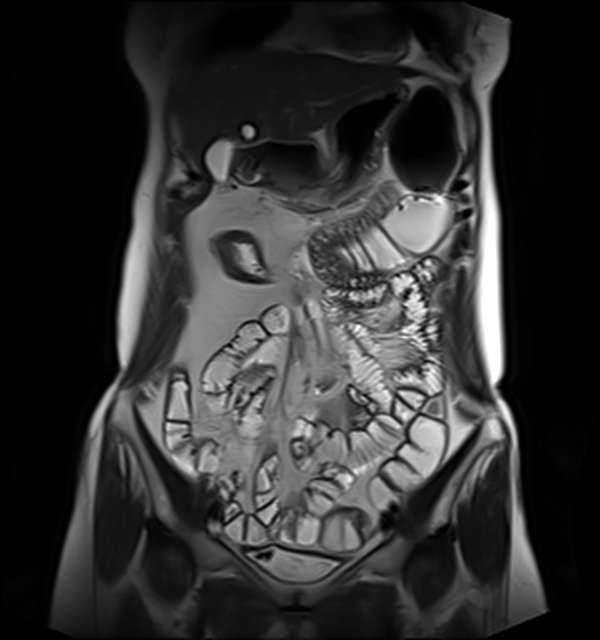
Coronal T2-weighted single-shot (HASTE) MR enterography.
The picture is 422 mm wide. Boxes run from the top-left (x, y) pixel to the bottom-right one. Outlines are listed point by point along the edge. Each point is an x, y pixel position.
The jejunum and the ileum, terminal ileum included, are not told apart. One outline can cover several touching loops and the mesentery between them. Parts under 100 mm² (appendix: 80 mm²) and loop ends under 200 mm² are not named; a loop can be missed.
This slice shows the stomach on both sides of the midline, the small bowel on both sides of the midline, the transverse colon on both sides of the midline and the sigmoid colon.
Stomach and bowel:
- Stomach: outline 396,82 405,82 409,86 409,97 385,128 381,173 357,199 335,209 306,213 292,209 279,195 265,187 248,187 230,177 232,156 242,144 260,138 319,138 325,144 326,130 334,118 366,96
- Small bowel: outline 386,182 395,188 397,201 353,239 340,245 337,255 354,270 366,274 375,272 391,276 411,268 424,256 439,256 449,266 447,279 431,294 431,309 439,316 441,324 437,351 445,374 445,387 441,393 430,395 405,424 403,439 393,453 358,475 351,489 323,516 315,545 300,547 270,543 252,547 234,543 222,531 224,502 214,484 205,475 182,471 162,441 164,400 170,370 174,366 183,366 187,370 191,386 189,421 193,439 199,442 211,438 223,448 220,474 234,470 241,474 243,485 235,492 235,499 243,511 248,514 254,511 254,472 262,456 272,450 279,456 273,491 282,502 293,500 312,477 294,465 290,453 294,420 303,416 347,430 350,402 344,390 352,381 346,360 330,337 330,324 325,319 310,319 304,311 306,302 319,300 326,287 314,275 308,240 318,228 359,214, excluding the area inside outline 394,298 399,300 401,309 383,331 388,334 395,332 417,352 419,359 415,363 406,363 386,371 376,357 380,347 376,337 378,328 368,325 366,318 370,310 379,308; outline 274,304 285,304 293,319 283,335 272,335 251,356 262,364 275,366 277,375 269,386 261,410 261,433 257,439 244,439 227,413 210,407 208,396 200,389 200,374 210,356 234,337 242,322 257,320 268,306
- Transverse colon: box (208, 230) to (271, 283); box (288, 246) to (313, 277); outline 422,86 439,88 449,98 455,114 459,161 447,192 453,206 453,225 433,251 410,257 389,273 358,271 338,255 338,248 353,240 408,193 390,165 386,130 402,106
- Sigmoid colon: box (318, 506) to (373, 553); outline 436,394 443,394 445,398 445,421 449,426 449,445 441,463 431,475 402,493 397,501 381,511 374,509 366,495 368,480 404,439 406,424 420,411 424,402